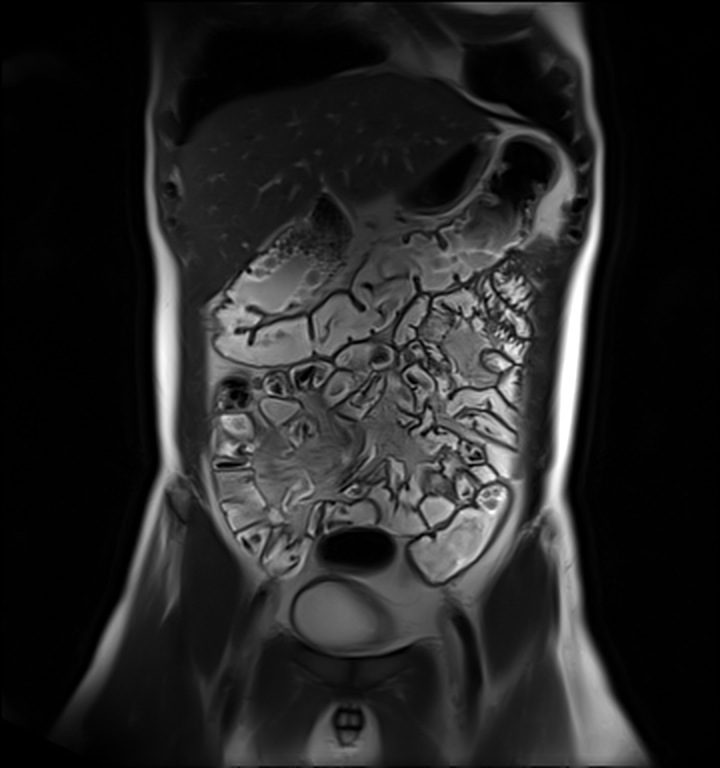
Coronal T2-weighted MRI of the abdomen and pelvis (MR enterography).
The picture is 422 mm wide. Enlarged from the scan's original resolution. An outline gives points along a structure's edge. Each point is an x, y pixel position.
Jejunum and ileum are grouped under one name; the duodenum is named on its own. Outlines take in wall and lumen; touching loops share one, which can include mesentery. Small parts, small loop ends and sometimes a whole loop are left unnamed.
Seen on this image: the stomach to the left of the midline, the small intestine on both sides of the midline, the cecum to the right of the midline, the ascending colon to the right of the midline, the transverse colon on both sides of the midline, the descending colon to the left of the midline and the sigmoid colon.
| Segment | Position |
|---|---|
| stomach | outline 468,140 485,142 491,152 473,189 445,213 418,215 408,211 400,203 400,192 444,152 |
| small intestine | outline 538,238 545,238 551,249 531,312 533,343 523,380 519,475 482,485 447,523 431,531 396,537 373,525 340,527 324,533 315,542 305,567 297,575 268,575 228,529 210,475 212,450 226,440 249,440 256,433 250,413 258,397 254,380 274,368 331,358 354,342 387,338 390,328 414,298 443,294 469,284 514,248 525,248, excluding the area inside outline 460,328 471,330 481,340 477,363 483,373 479,379 470,379 462,373 456,360 444,349 448,334, outline 302,394 311,394 319,400 337,434 337,449 324,453 311,467 294,461 300,448 319,440 322,435 322,426 304,407, outline 436,400 441,404 441,411 443,412 443,415 463,431 456,431 455,429 444,425 443,423 438,423 438,420 436,419 436,410 434,409 434,402, outline 382,406 391,410 395,423 407,432 423,454 417,465 408,467 395,455 382,455 378,444 374,443 374,428 370,427 367,433 364,431 362,422, outline 264,446 271,446 273,452 271,475 262,475 254,463 258,452 and outline 320,486 324,490 327,490 328,488 333,490 333,493 327,497 325,495 318,495 |
| cecum | outline 246,412 251,414 255,424 253,437 226,439 217,449 212,449 210,440 214,420 224,414 |
| ascending colon | outline 230,374 241,374 247,380 251,399 243,410 245,413 224,413 212,423 216,386 |
| transverse colon | outline 514,134 531,134 545,140 559,160 559,179 539,202 525,241 493,267 469,283 443,293 414,297 391,327 369,339 348,343 331,357 258,369 228,361 214,351 212,310 222,299 226,286 250,258 269,248 276,236 288,228 303,226 316,196 329,194 337,200 349,218 351,237 341,250 341,265 333,277 288,314 309,312 330,294 347,290 354,272 376,248 399,240 412,230 433,230 455,216 482,191 502,144 |
| descending colon | outline 496,480 509,484 513,490 511,511 491,547 464,571 444,557 430,532 445,526 482,486 |
| sigmoid colon | outline 354,526 381,528 395,538 397,551 391,565 377,573 358,575 326,569 318,563 318,540 334,530; outline 422,532 429,532 433,545 443,557 465,573 439,587 426,585 410,569 404,555 406,542 |